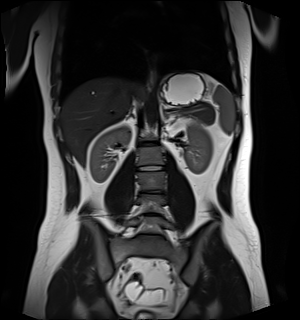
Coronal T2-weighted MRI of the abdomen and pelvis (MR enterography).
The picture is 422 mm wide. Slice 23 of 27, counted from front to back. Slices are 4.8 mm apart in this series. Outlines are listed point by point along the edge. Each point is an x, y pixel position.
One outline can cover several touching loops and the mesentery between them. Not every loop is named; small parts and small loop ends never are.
This slice shows the stomach on the left side, the sigmoid colon and the rectum.
Stomach: outline 182,72 194,72 199,74 206,85 205,92 200,100 191,105 174,106 167,104 159,95 161,85 173,74.
The sigmoid colon occupies outline 135,272 139,272 141,274 142,284 145,289 163,288 165,290 165,298 162,305 147,306 136,304 128,300 124,294 123,286.
The rectum occupies outline 142,309 153,312 155,315 154,319 135,319 135,313.